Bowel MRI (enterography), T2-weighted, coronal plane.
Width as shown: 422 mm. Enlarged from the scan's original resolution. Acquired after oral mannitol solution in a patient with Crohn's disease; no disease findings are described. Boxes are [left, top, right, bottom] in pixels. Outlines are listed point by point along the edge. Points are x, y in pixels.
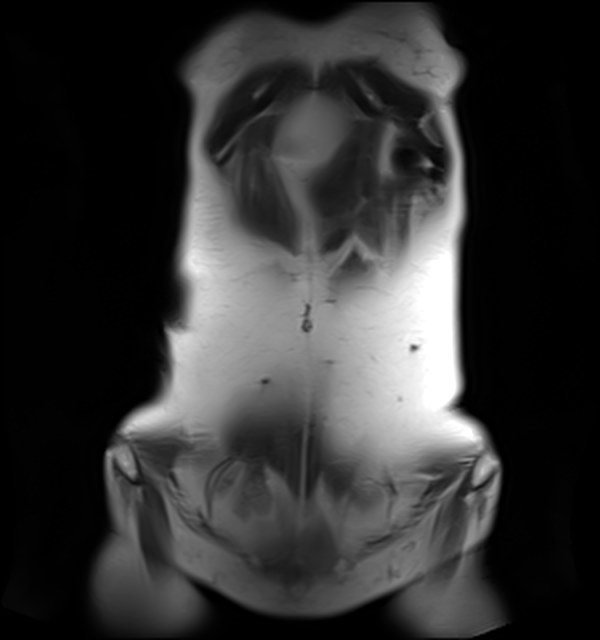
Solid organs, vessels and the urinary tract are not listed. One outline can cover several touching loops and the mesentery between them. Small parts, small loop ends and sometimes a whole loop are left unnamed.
Seen on this image: the stomach and the transverse colon on the patient's left.
Gastrointestinal tract on this slice:
- Stomach: box [312, 132, 363, 215]
- Transverse colon: box [392, 140, 419, 173]